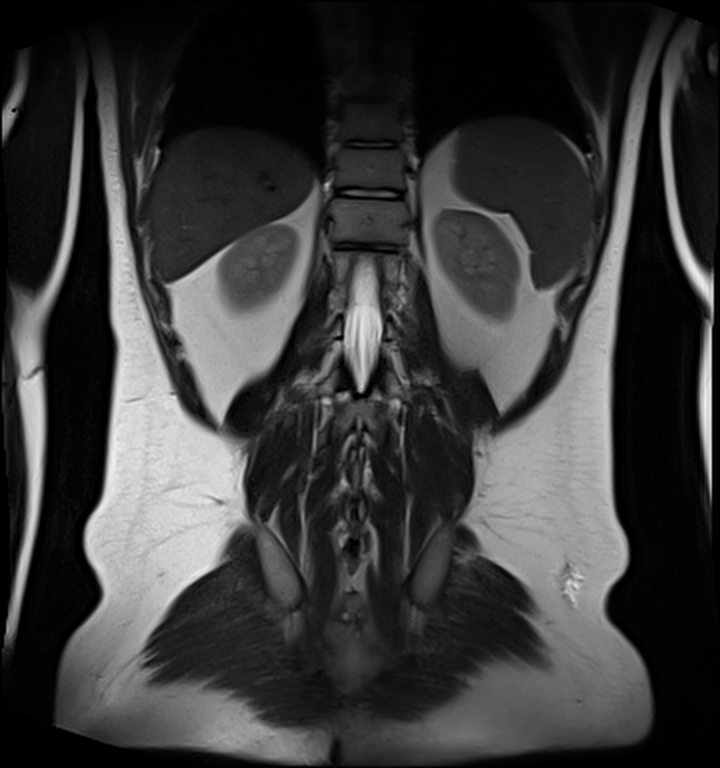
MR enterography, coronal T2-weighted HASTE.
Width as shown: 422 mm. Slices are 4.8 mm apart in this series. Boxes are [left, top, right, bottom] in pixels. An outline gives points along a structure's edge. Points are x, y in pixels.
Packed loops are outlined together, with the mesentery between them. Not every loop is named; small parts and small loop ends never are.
No stomach, small bowel, colon or rectum is identified on this slice.